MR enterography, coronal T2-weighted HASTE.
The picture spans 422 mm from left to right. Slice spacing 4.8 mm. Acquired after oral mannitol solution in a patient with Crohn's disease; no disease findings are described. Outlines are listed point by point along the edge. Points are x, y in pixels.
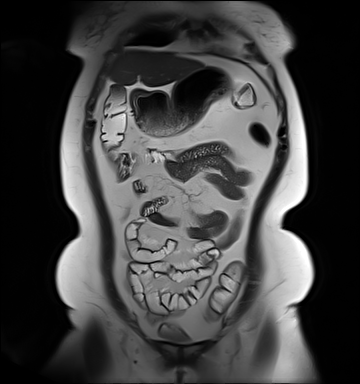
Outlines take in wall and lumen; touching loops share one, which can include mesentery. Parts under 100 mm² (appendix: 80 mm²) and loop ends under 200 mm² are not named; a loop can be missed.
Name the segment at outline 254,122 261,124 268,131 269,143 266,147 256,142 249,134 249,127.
Descending colon.
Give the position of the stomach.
Outline 207,65 222,68 230,78 231,86 224,96 211,104 206,114 190,127 172,136 154,137 138,129 129,108 128,94 132,88 158,89 169,95 173,84 194,69.
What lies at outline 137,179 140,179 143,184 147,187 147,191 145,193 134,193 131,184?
Small intestine.
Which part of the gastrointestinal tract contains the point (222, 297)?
Sigmoid colon.
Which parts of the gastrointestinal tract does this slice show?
Seen on this image: the stomach on both sides of the midline, the small intestine on both sides of the midline, the transverse colon on both sides of the midline, the descending colon on the patient's left and the sigmoid colon on the patient's left.